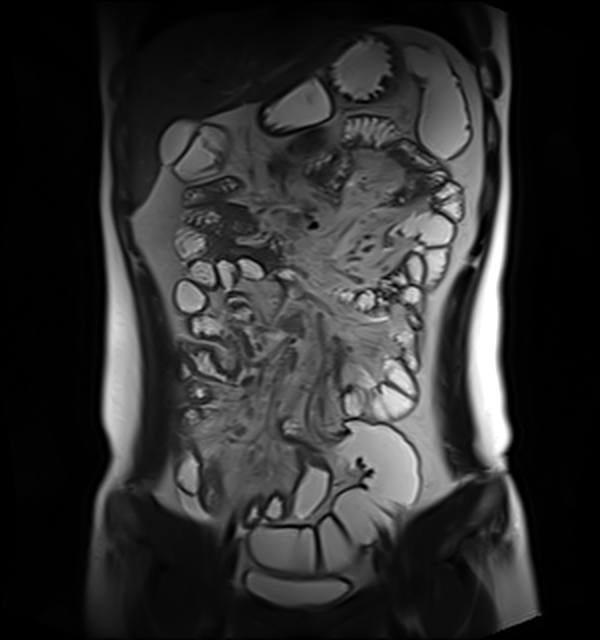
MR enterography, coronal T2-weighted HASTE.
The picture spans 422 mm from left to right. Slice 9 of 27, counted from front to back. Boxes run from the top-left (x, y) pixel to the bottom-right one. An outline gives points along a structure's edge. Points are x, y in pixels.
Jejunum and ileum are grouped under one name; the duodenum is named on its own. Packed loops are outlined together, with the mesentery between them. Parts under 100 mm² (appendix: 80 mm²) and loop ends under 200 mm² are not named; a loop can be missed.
The stomach is seen at outline 374,30 389,32 399,44 403,69 391,97 380,99 373,105 352,105 338,97 337,113 331,123 320,125 301,137 266,137 258,131 254,121 258,104 265,102 270,94 295,84 306,74 327,80 328,68 338,54 362,34.
The small intestine appears in 4 parts: outline 222,176 243,182 241,189 224,197 223,201 251,210 264,236 275,234 276,238 283,240 283,251 279,252 281,257 290,268 305,274 301,284 303,297 279,324 289,332 291,339 261,362 259,377 253,383 244,387 233,381 205,382 213,392 213,401 203,406 203,423 192,427 182,425 176,419 176,414 188,407 188,400 182,395 184,382 176,377 176,362 180,356 174,349 174,342 178,338 187,338 213,346 217,361 224,370 235,370 238,358 229,349 218,345 215,339 196,339 186,331 186,316 178,313 172,305 172,288 190,270 174,255 170,236 182,225 178,221 178,210 184,207 184,190, minus the area inside outline 268,278 281,284 285,297 271,321 264,325 250,303 248,294 245,291 236,291 236,288 244,280 263,282 and outline 214,290 225,292 225,303 231,308 231,317 235,325 241,328 241,337 251,346 251,351 244,347 242,340 225,323 206,311; box (172, 444) to (221, 525); outline 298,450 323,458 329,464 331,493 325,503 303,521 292,515 285,521 262,521 251,529 242,529 242,508 246,502 258,494 267,496 274,488 292,491 300,473; outline 348,114 379,114 397,122 404,136 415,140 420,150 453,172 467,202 463,221 455,232 449,265 423,306 423,325 419,334 421,363 417,368 421,389 417,407 405,421 348,417 342,409 340,392 350,384 363,388 380,379 384,373 384,356 398,355 396,332 406,323 406,310 403,307 392,309 385,321 368,319 363,309 336,295 336,288 365,292 391,272 418,242 397,235 392,237 388,230 405,220 408,214 431,208 434,200 431,193 422,193 411,201 398,201 398,194 412,175 410,164 399,149 374,151 367,147 352,147 355,173 347,178 337,197 328,195 320,187 332,169 331,163 311,177 302,175 298,165 300,156 318,146 337,146 342,141 340,122.
The transverse colon lies in 2 separate regions: box (168, 122) to (231, 183); box (400, 42) to (457, 83).
The descending colon is seen at box (414, 78) to (473, 161).
The sigmoid colon is seen at outline 278,416 297,420 314,438 327,438 330,432 341,430 340,416 391,422 413,438 423,456 421,497 401,512 401,535 397,543 388,545 382,541 371,549 364,549 349,571 329,579 282,577 252,565 244,549 246,532 258,524 301,524 310,516 319,514 324,504 358,475 350,469 345,457 333,451 312,451 299,441 282,441 274,431.